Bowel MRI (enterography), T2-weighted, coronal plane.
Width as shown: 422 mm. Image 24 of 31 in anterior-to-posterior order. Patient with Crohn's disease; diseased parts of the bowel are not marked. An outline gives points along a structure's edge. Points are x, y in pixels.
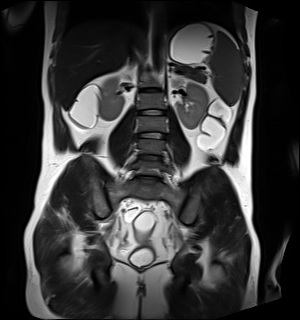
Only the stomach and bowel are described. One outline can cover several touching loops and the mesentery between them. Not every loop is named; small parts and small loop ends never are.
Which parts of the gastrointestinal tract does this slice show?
This slice shows the stomach to the left of the midline, the small intestine, the ascending colon to the right of the midline, the descending colon to the left of the midline, the sigmoid colon and the rectum.
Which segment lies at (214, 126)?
Descending colon.
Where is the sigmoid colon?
Outline 144,210 149,210 154,213 156,222 153,228 141,228 132,224 137,215.
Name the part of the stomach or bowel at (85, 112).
Ascending colon.
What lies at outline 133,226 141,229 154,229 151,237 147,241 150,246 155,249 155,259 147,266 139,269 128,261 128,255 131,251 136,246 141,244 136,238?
Rectum.
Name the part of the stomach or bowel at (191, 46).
Stomach.